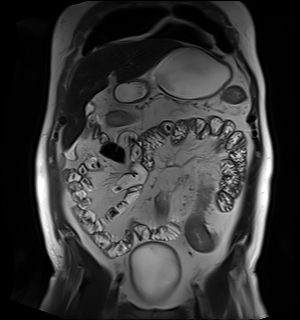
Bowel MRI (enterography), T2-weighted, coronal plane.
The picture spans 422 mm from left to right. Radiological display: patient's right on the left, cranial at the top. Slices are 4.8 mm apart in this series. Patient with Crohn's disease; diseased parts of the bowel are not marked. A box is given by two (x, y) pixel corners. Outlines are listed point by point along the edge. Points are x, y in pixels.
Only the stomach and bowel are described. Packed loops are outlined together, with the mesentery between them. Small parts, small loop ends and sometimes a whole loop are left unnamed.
The slice passes through the stomach on both sides, the small bowel on both sides, the transverse colon on both sides and the sigmoid colon.
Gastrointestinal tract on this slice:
- Stomach: box (113, 79)-(149, 103); box (150, 45)-(232, 100)
- Small bowel: outline (90, 114) (98, 115) (99, 120) (96, 123) (99, 125) (99, 131) (105, 132) (109, 141) (115, 143) (117, 136) (124, 130) (131, 130) (139, 135) (147, 129) (158, 125) (164, 120) (175, 122) (180, 119) (196, 117) (205, 120) (211, 115) (218, 116) (223, 120) (231, 120) (235, 124) (235, 129) (239, 130) (244, 134) (247, 150) (241, 189) (234, 200) (232, 209) (227, 212) (220, 211) (215, 200) (216, 193) (220, 189) (219, 181) (222, 177) (220, 161) (228, 155) (225, 150) (216, 150) (219, 140) (211, 135) (203, 139) (197, 139) (195, 135) (190, 132) (178, 145) (172, 145) (168, 136) (164, 144) (157, 147) (152, 153) (154, 166) (153, 169) (148, 173) (148, 176) (142, 186) (137, 199) (129, 205) (122, 213) (116, 215) (111, 221) (106, 223) (103, 226) (103, 230) (112, 235) (114, 241) (117, 241) (124, 237) (125, 230) (129, 228) (132, 220) (144, 224) (149, 228) (164, 226) (170, 221) (174, 221) (179, 226) (181, 233) (176, 239) (170, 241) (142, 240) (134, 242) (126, 253) (114, 258) (107, 257) (94, 243) (90, 236) (81, 228) (75, 217) (72, 208) (76, 203) (72, 199) (71, 194) (67, 188) (67, 182) (63, 171) (71, 168) (76, 169) (88, 155) (97, 156) (101, 168) (87, 173) (87, 176) (92, 184) (92, 189) (87, 192) (87, 196) (91, 199) (91, 203) (88, 208) (94, 212) (96, 217) (99, 219) (105, 215) (109, 208) (120, 202) (126, 193) (125, 190) (115, 193) (111, 190) (111, 188) (117, 183) (123, 174) (130, 171) (130, 150) (128, 147) (123, 148) (123, 162) (113, 161) (103, 156) (99, 151) (101, 144) (100, 138) (92, 137) (93, 128) (86, 138) (82, 138) (80, 133) (83, 130); outline (76, 140) (77, 140) (77, 143) (75, 145) (77, 158) (75, 160) (69, 160) (64, 156) (63, 152) (68, 149)
- Transverse colon: box (105, 111)-(135, 127); box (220, 85)-(247, 104)
- Sigmoid colon: box (153, 193)-(169, 220); box (184, 182)-(217, 253)